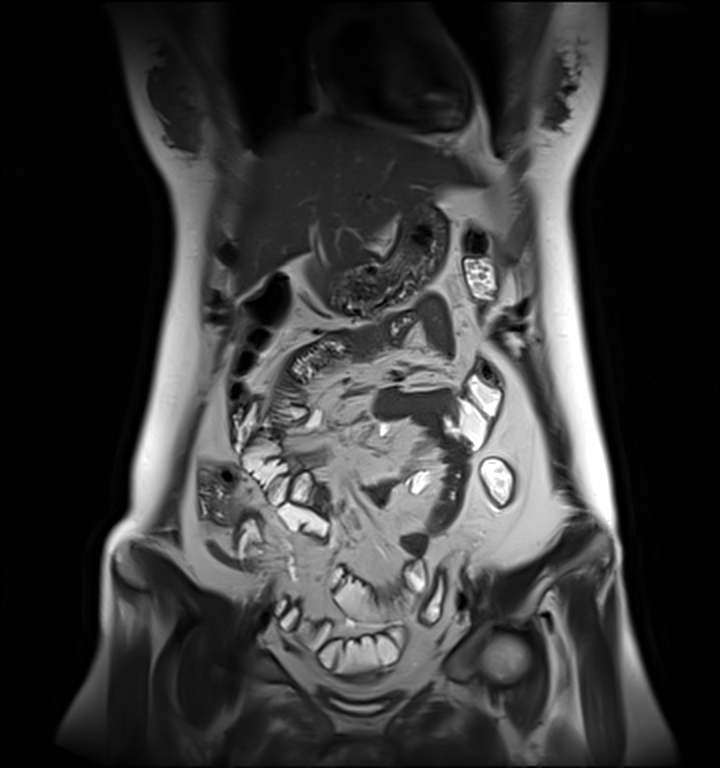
Magnetic resonance enterography at 3 T, coronal T2 HASTE.
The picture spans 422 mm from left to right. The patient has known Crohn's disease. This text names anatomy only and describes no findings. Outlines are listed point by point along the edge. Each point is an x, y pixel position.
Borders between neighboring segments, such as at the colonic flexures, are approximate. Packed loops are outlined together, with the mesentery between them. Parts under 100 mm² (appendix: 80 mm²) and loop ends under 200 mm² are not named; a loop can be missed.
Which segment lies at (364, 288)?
Stomach.
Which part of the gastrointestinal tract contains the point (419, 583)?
Small intestine.
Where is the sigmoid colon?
Outline (442, 560) (449, 568) (449, 591) (443, 615) (435, 625) (424, 627) (416, 621) (416, 612) (430, 589) (434, 570).
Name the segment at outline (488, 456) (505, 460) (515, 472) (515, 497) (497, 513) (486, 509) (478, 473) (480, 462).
Descending colon.
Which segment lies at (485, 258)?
Transverse colon.
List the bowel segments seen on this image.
Seen on this image: the stomach, the small intestine on both sides of the midline, the appendix to the right of the midline, the ascending colon to the right of the midline, the transverse colon on both sides of the midline, the descending colon to the left of the midline and the sigmoid colon to the left of the midline.